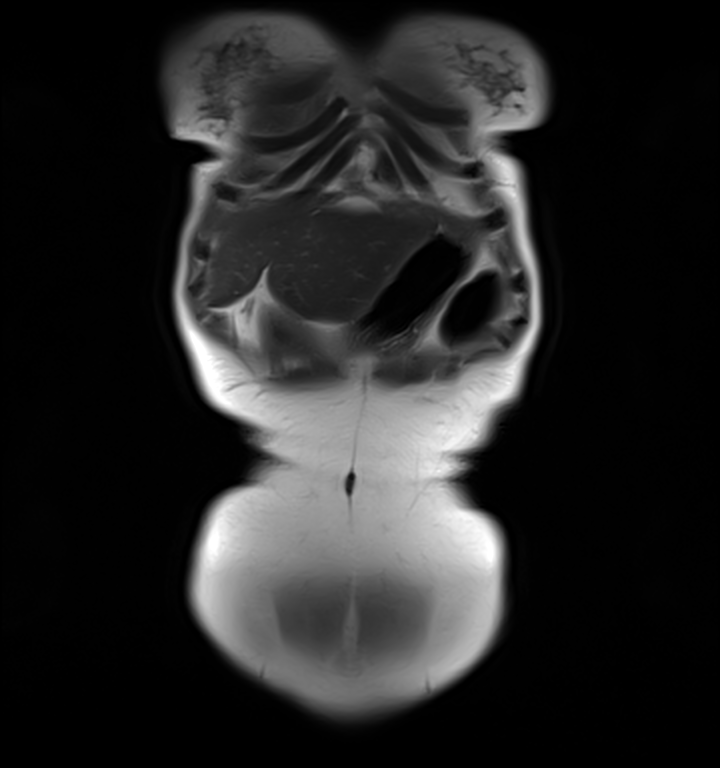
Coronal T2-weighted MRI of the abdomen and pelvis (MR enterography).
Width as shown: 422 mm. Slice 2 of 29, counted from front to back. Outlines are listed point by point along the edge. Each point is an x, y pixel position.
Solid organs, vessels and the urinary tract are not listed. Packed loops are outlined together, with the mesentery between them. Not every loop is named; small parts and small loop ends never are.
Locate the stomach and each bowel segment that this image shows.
Stomach, 2 separate parts: outline 268,312 277,314 286,326 303,338 303,351 276,353 268,347 268,334 262,321; outline 438,234 465,244 473,259 469,271 451,286 415,351 403,357 374,357 350,347 348,336 354,324 402,271 408,256.
The transverse colon occupies outline 482,270 493,270 499,276 503,311 499,315 496,313 495,319 485,329 469,339 446,345 442,337 446,306 450,298 453,300 454,294 457,296 460,288 473,282.